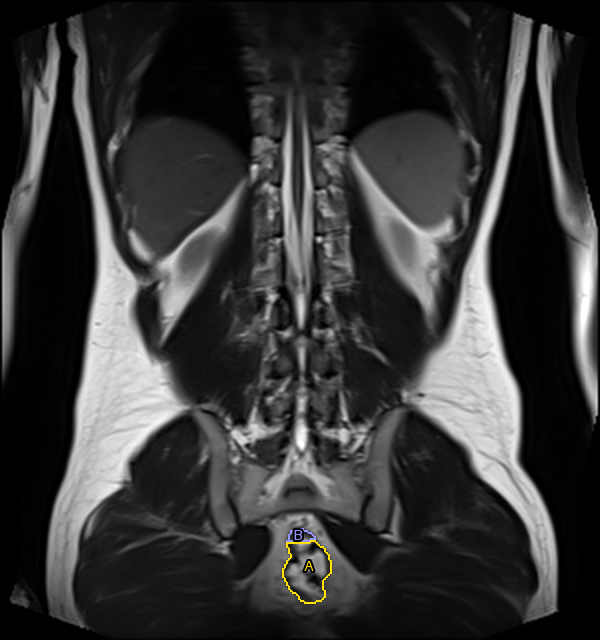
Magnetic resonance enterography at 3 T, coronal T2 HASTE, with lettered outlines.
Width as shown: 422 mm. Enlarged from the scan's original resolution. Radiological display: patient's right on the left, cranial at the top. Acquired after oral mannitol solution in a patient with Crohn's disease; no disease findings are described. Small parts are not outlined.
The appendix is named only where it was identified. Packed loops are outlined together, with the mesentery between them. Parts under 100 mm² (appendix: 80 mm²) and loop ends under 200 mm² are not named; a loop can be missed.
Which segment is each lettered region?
A: rectum
B: sigmoid colon